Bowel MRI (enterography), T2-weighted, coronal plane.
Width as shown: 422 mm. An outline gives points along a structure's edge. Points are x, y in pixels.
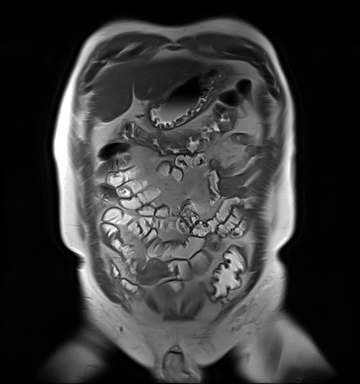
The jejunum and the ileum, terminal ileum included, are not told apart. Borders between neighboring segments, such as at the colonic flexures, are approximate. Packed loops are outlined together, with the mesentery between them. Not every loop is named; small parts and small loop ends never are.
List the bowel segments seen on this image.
The slice passes through the stomach on both sides, the jejunum/ileum on both sides, the transverse colon on both sides and the sigmoid colon on the left side.
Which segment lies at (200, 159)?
Jejunum/ileum.
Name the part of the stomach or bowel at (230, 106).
Transverse colon.
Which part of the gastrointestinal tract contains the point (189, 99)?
Stomach.
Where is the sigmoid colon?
Outline 230,244 245,247 247,270 245,274 241,276 242,283 240,286 230,290 227,297 222,297 220,300 211,302 208,299 208,296 213,292 211,273 221,261 221,254.